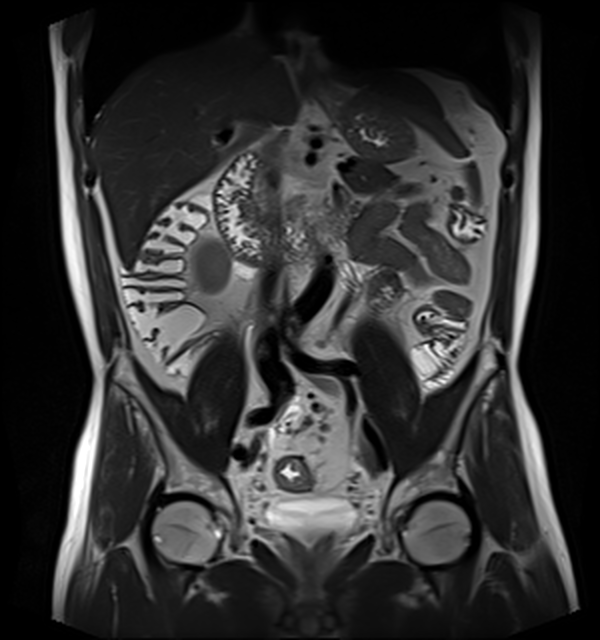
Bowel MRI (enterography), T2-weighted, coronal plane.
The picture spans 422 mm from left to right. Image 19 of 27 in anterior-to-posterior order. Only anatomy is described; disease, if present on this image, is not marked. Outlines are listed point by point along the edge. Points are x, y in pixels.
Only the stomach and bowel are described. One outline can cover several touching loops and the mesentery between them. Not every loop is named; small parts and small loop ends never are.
This slice shows the stomach, the duodenum on both sides of the midline, the small intestine on both sides of the midline, the appendix on the patient's right, the cecum on the patient's right, the ascending colon on the patient's right, the descending colon on the patient's left and the sigmoid colon.
The stomach lies at outline 326,88 341,88 360,100 387,108 407,122 415,134 413,153 391,163 374,163 362,157 320,105 318,92.
The duodenum occupies outline 248,150 261,158 261,169 253,180 251,201 257,219 263,222 266,230 279,230 284,220 295,220 307,228 312,222 325,218 328,212 335,212 344,204 359,202 361,209 345,235 301,263 250,265 236,259 216,227 212,192 232,160.
Small intestine, 5 separate parts: outline 190,346 194,350 201,346 197,363 191,373 185,377 168,375 164,366 175,364; outline 290,404 297,404 301,408 303,415 309,418 309,425 295,433 272,433 270,430; outline 374,198 389,200 400,210 412,202 427,202 431,208 427,223 465,256 471,268 469,283 463,287 452,287 439,279 427,287 406,283 401,299 381,317 372,317 368,302 360,301 342,287 340,266 348,259 342,238 362,206, not counting the area inside outline 396,220 399,220 397,222 397,231 401,234 402,238 405,238 413,246 413,249 411,247 408,247 405,243 402,243 399,239 396,239 395,237 392,237 391,235 384,233 384,230 386,228 389,228; outline 436,328 463,334 465,341 461,346 461,361 451,372 449,379 429,391 424,391 422,380 410,359 410,348 414,344 433,340; outline 434,290 451,290 465,296 473,304 473,313 469,319 448,319 430,301.
Appendix: outline 210,330 217,330 221,335 219,337 212,335 207,341 204,341 201,345 198,345 195,349 190,345 198,336 203,336 206,332 209,332.
The cecum is seen at outline 180,302 191,302 201,308 205,314 205,325 185,344 183,351 171,363 162,365 144,347 144,340 155,340 158,337 158,324 162,314.
The ascending colon lies at outline 196,192 211,194 211,211 209,223 197,232 195,241 183,254 185,269 181,277 187,301 166,309 157,324 157,337 144,339 142,343 126,315 120,283 122,272 129,272 138,259 146,232 158,212 170,202.
The descending colon lies in 2 separate regions: outline 424,302 437,306 448,320 465,322 467,335 443,327 436,327 433,335 425,337 416,333 412,329 410,316 412,310; outline 454,196 461,196 464,206 485,218 487,227 481,239 473,243 460,243 448,233 446,218 448,206 454,201.
The sigmoid colon occupies outline 290,454 299,454 305,458 315,480 315,485 309,491 284,491 274,483 274,462.